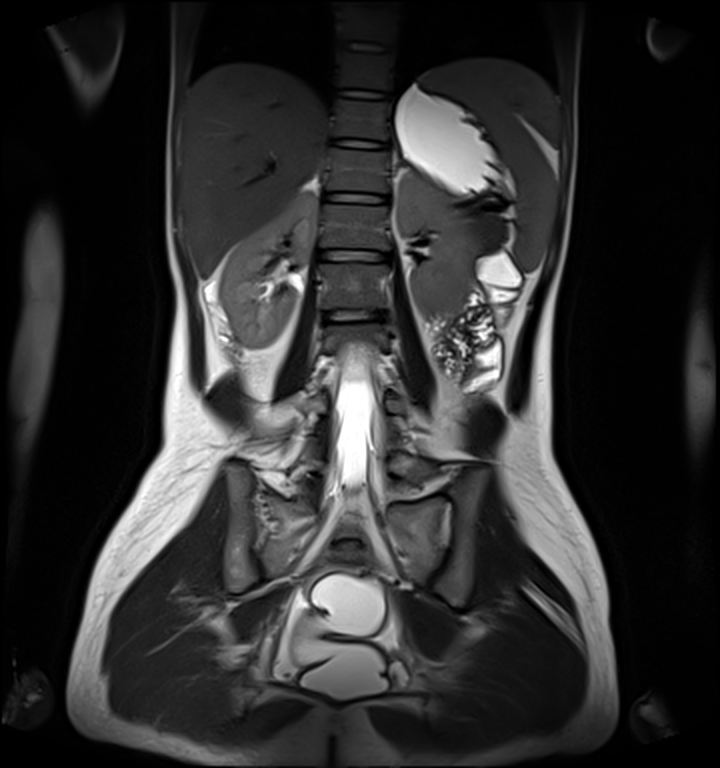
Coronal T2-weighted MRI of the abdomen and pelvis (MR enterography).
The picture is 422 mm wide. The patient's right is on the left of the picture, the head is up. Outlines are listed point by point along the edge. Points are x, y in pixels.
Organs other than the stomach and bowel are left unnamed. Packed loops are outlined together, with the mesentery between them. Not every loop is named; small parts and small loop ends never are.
The stomach occupies outline 410,84 461,102 483,126 497,150 501,170 501,179 489,191 473,199 456,197 400,157 392,129 392,110 400,92.
The jejunum/ileum lies at outline 474,288 483,292 491,306 497,333 487,345 473,352 459,379 446,377 432,355 434,336 430,324 434,320 453,320.
Ascending colon: outline 210,282 215,284 217,301 227,318 233,343 243,352 243,361 232,359 216,339 214,324 204,303 204,286.
The descending colon lies in 2 separate regions: outline 498,332 505,342 503,377 487,393 466,397 458,382 466,373 474,352 487,346; outline 500,248 511,254 525,276 525,287 503,327 498,327 494,310 474,279 474,260.
Sigmoid colon: outline 328,572 377,576 383,580 387,619 377,635 373,627 350,623 327,609 310,607 306,601 308,590 316,578.
The rectum lies at outline 310,608 333,612 350,624 375,630 371,641 389,656 391,691 379,697 332,701 296,687 298,670 288,659 288,636 300,612.